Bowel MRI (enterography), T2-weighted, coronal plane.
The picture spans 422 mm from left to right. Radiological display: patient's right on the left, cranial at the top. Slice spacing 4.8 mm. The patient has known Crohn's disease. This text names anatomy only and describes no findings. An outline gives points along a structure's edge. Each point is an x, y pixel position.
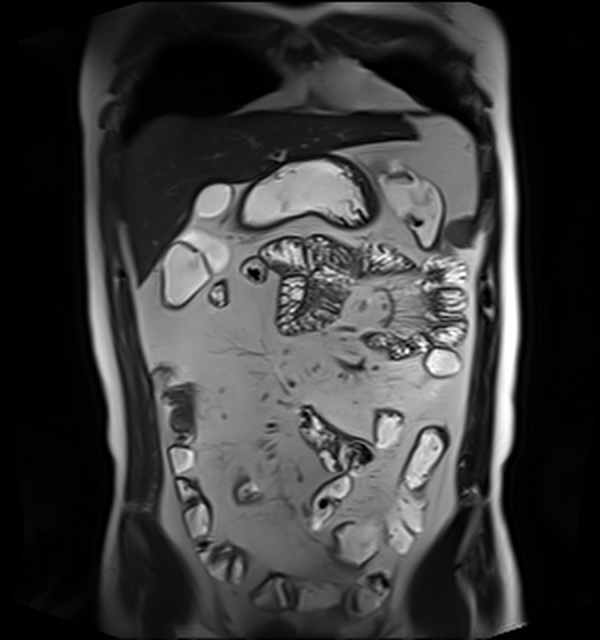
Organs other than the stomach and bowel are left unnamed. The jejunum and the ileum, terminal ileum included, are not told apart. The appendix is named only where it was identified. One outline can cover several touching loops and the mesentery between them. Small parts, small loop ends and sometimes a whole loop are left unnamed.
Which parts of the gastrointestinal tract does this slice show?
The slice passes through the stomach on both sides, the small intestine on both sides, the cecum on the right side, the ascending colon on the right side, the transverse colon on both sides, the descending colon on the left side and the sigmoid colon.
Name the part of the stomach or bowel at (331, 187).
Stomach.
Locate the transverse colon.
Outline (190, 228) (203, 230) (225, 240) (229, 248) (229, 261) (219, 273) (214, 275) (204, 261) (204, 256) (189, 243) (178, 239); outline (390, 160) (397, 160) (416, 174) (433, 180) (443, 196) (414, 213) (407, 225) (390, 209) (376, 183) (376, 176) (386, 169).
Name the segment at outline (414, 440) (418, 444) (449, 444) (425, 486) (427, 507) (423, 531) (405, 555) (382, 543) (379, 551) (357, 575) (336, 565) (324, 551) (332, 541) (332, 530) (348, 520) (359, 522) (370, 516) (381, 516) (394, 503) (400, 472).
Sigmoid colon.
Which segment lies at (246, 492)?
Small intestine.